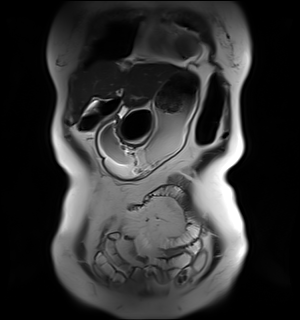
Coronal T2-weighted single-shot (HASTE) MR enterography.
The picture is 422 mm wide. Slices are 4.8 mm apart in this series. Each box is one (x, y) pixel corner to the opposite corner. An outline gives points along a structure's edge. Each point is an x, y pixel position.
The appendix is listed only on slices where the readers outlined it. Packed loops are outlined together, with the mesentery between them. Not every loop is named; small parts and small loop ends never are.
The slice passes through the stomach on both sides, the duodenum on the right side, the jejunum/ileum on both sides, the transverse colon on both sides and the sigmoid colon on the left side.
The stomach lies at outline 179,68 187,68 193,71 197,74 200,80 198,107 190,124 186,144 177,155 164,162 145,178 136,181 121,181 116,179 107,172 102,165 101,157 95,151 95,133 103,122 116,116 116,118 120,120 116,125 115,129 124,143 138,145 147,140 152,133 155,123 155,118 150,106 153,96 162,83.
The duodenum is seen at outline 123,104 125,104 128,107 128,111 121,119 118,119 116,114.
The jejunum/ileum appears in 2 parts: outline 173,174 181,174 191,182 191,189 189,193 190,199 206,231 205,234 201,237 202,247 195,256 194,260 182,267 175,278 171,278 166,282 159,282 153,276 148,276 142,273 128,276 123,282 114,281 108,275 103,275 94,264 94,256 98,250 101,234 106,226 107,226 107,233 120,231 121,238 115,243 116,249 121,257 132,266 143,267 145,265 154,264 157,257 165,258 169,256 162,249 165,248 166,240 177,237 185,231 186,221 181,206 170,196 153,196 138,210 130,211 127,209 127,205 131,203 140,204 145,195 157,187 166,184 168,177; outline 126,235 128,235 131,238 133,238 134,239 134,241 135,242 135,250 136,251 136,253 134,255 133,254 132,255 132,254 130,252 130,250 131,249 131,243 129,241 126,241 125,240 125,236.
The transverse colon appears in 3 parts: outline 110,99 119,100 119,104 114,112 105,117 91,131 83,132 77,129 77,124 80,118 88,114 96,107 99,104 99,100; box (120, 110) to (150, 140); box (194, 72) to (224, 146).
The sigmoid colon is seen at outline 202,250 205,250 207,253 207,258 204,266 199,271 196,272 183,287 176,288 173,285 173,282 179,273 179,271 187,266 192,261 194,261 196,256.